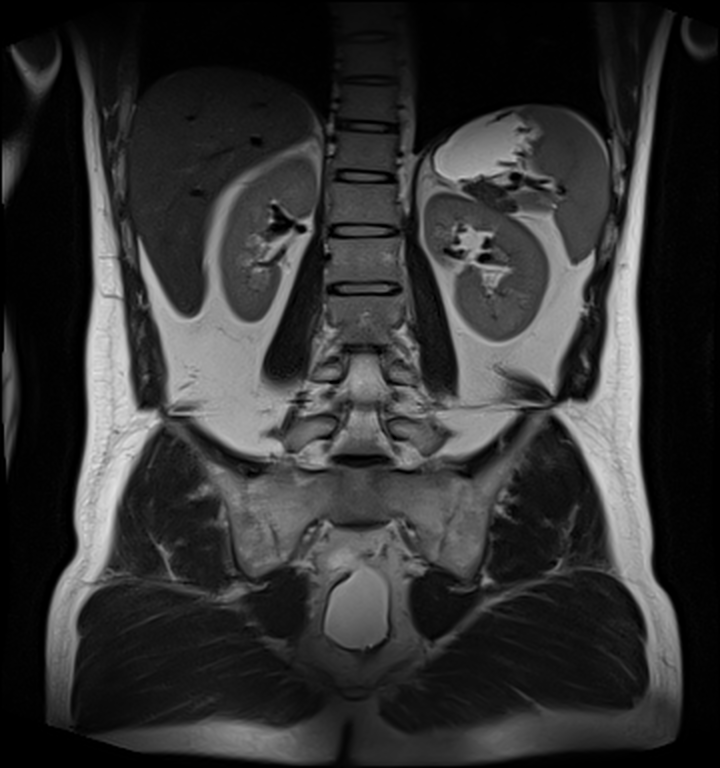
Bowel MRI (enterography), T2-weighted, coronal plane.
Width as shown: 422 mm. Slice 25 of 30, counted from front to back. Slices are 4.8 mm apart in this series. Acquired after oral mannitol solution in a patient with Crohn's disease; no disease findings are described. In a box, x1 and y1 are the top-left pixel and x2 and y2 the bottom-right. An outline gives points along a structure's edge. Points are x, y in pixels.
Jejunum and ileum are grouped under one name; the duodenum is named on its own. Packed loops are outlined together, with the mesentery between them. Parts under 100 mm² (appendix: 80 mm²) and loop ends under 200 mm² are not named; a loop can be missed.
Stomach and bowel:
- Stomach: box x1=430 y1=110 x2=539 y2=183
- Sigmoid colon: box x1=324 y1=548 x2=373 y2=577
- Rectum: box x1=320 y1=568 x2=391 y2=655